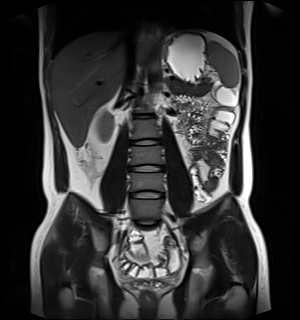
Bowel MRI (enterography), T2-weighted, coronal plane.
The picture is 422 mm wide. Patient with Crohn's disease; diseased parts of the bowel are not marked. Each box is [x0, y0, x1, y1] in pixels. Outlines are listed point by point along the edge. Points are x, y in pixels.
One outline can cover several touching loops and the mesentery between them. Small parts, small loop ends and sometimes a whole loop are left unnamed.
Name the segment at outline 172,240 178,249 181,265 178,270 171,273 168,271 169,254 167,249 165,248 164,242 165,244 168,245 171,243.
Sigmoid colon.
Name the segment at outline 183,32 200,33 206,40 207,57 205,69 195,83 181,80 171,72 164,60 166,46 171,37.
Stomach.
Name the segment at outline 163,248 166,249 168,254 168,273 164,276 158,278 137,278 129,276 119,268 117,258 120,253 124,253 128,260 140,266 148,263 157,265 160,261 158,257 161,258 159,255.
Small intestine.
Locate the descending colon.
Outline 194,163 199,163 201,165 204,190 207,193 211,194 210,198 206,201 200,200 193,190 194,184 190,178 189,166; box [207, 81, 239, 137].
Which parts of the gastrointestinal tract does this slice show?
Seen on this image: the stomach on the patient's left, the small intestine on both sides of the midline, the descending colon on the patient's left, the sigmoid colon and the rectum.